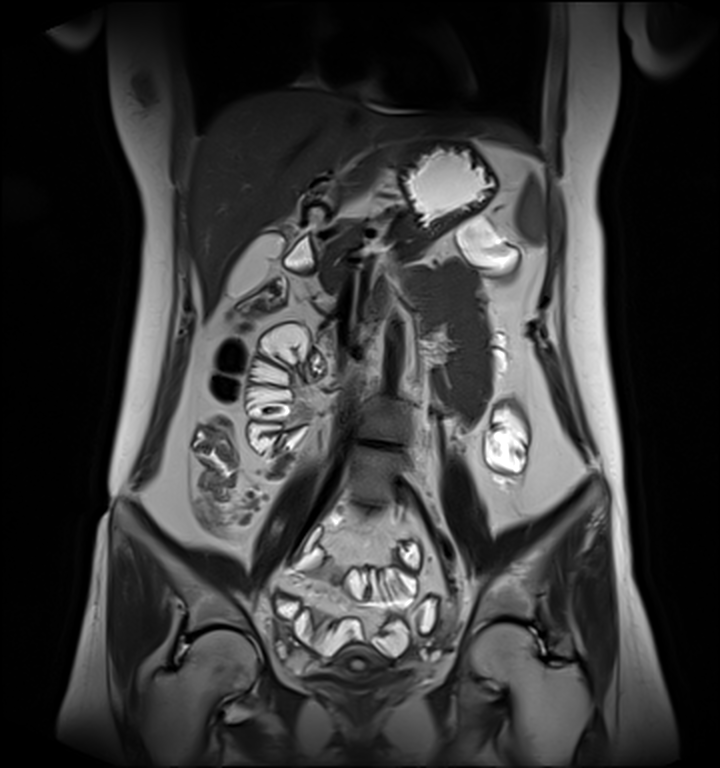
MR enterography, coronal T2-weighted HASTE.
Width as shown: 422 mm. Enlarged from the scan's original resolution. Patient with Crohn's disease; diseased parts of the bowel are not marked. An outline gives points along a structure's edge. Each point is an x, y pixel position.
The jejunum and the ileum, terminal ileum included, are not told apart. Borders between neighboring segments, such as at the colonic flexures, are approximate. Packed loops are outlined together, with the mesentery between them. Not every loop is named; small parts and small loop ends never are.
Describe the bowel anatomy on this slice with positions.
The stomach lies at outline 442,138 471,142 497,174 499,189 479,213 441,235 430,235 418,227 396,178 408,156 426,142.
The duodenum lies in 2 separate regions: outline 304,234 311,236 317,250 317,269 311,275 296,275 282,267 280,258 284,250; outline 380,272 387,276 389,282 389,287 383,294 383,319 370,321 366,317 364,306 370,301 372,290 380,281.
The small bowel lies in 4 separate regions: outline 280,322 305,324 327,350 331,363 325,379 295,386 295,403 309,410 309,431 295,448 289,465 272,473 272,462 254,453 244,437 248,419 244,384 258,336; outline 274,590 295,594 310,608 334,618 359,618 365,641 348,645 329,659 318,657 301,645 290,645 287,655 282,657 272,639 270,616 276,614 270,605 270,596; outline 318,526 323,528 319,538 321,545 342,570 362,564 387,566 392,561 392,550 398,540 415,538 421,542 423,565 419,572 419,593 403,614 411,630 411,643 399,657 382,655 368,643 384,623 388,615 385,609 356,601 341,587 325,579 296,575 288,569 312,530; outline 448,256 465,260 477,272 491,308 493,393 481,417 471,425 446,413 442,398 428,381 432,364 448,351 450,336 446,326 432,327 416,337 422,304 408,299 400,285 406,266 425,262 435,268.
Cecum: outline 202,496 225,500 221,510 225,518 221,535 206,531 194,515 194,504.
The ascending colon lies in 2 separate regions: outline 214,416 231,420 231,441 239,456 235,483 229,490 227,501 206,497 198,487 198,480 206,468 190,449 196,426 209,422; outline 226,338 239,338 247,350 247,363 239,376 239,395 227,405 216,401 208,389 214,354.
The transverse colon lies in 3 separate regions: outline 280,276 289,278 287,309 278,309 269,315 234,313 234,302; outline 472,216 485,216 493,225 480,229 467,245 458,247 454,232; outline 492,332 503,332 507,338 505,349 509,356 509,367 503,375 497,377.
The descending colon appears in 2 parts: outline 488,226 495,226 521,252 519,269 509,281 486,277 477,267 470,265 458,249 467,246 480,230; outline 502,398 515,398 531,426 527,465 517,485 507,491 492,481 492,472 482,459 482,438 490,425 490,410.
The sigmoid colon occupies outline 428,592 441,596 441,621 431,635 422,637 414,627 414,606.